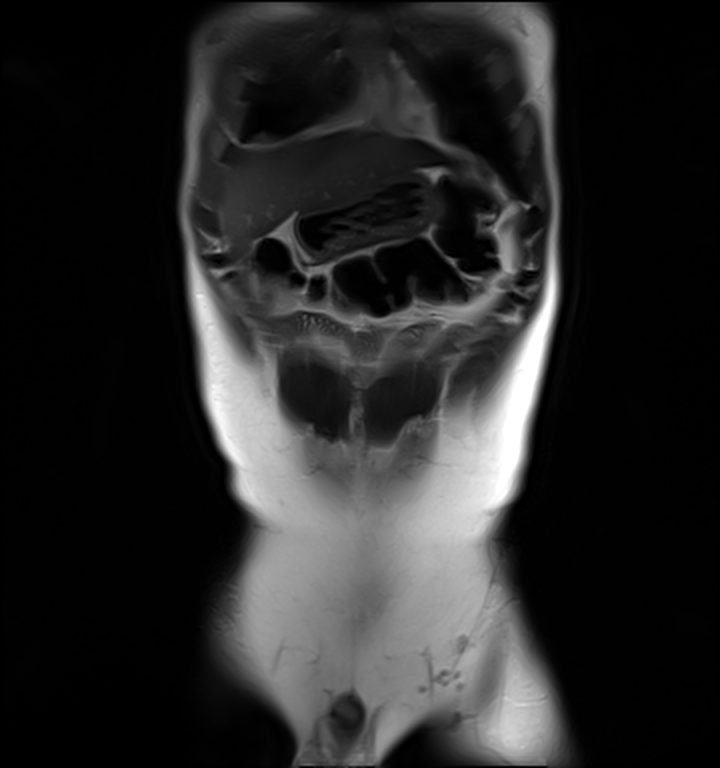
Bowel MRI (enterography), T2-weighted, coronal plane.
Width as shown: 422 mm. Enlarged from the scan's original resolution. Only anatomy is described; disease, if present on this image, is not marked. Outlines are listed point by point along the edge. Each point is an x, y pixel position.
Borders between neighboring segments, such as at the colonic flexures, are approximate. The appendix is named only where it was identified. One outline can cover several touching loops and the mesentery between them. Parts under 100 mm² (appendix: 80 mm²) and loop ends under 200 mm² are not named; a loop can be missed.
This slice shows the stomach on both sides of the midline, the small intestine on both sides of the midline and the transverse colon on both sides of the midline.
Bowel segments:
- Stomach: outline 414,172 429,178 435,198 431,221 415,235 332,255 323,261 314,259 296,243 290,226 300,212
- Small intestine: outline 298,310 315,310 328,318 335,318 340,328 347,326 358,338 378,326 385,326 385,343 371,357 356,359 350,344 339,331 284,331 284,318; outline 426,318 437,318 439,329 423,343 407,351 398,351 394,338 406,326; outline 454,324 473,324 475,333 455,351 446,353 440,347 440,338
- Transverse colon: outline 440,176 477,180 505,200 505,213 489,228 499,242 501,269 465,305 434,305 414,299 405,309 383,317 363,311 344,313 329,299 323,305 308,305 302,299 301,289 264,279 252,267 256,242 277,238 287,246 296,270 308,278 321,274 331,286 334,266 348,258 371,256 386,244 412,238 431,240 436,229 436,184